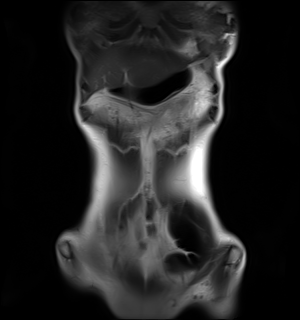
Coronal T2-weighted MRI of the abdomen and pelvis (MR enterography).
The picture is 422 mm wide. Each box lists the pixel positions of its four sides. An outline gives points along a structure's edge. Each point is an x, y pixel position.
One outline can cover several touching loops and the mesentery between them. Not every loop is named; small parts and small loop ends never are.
This slice shows the stomach on both sides of the midline and the sigmoid colon on the patient's left.
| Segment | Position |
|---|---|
| stomach | outline (183, 69) (189, 69) (191, 71) (192, 76) (189, 83) (180, 91) (154, 105) (141, 104) (124, 97) (111, 94) (108, 91) (109, 88) (118, 86) (129, 86) (133, 88) (147, 87) (159, 82) (170, 74) |
| sigmoid colon | box left=164, top=214, right=203, bottom=272 |